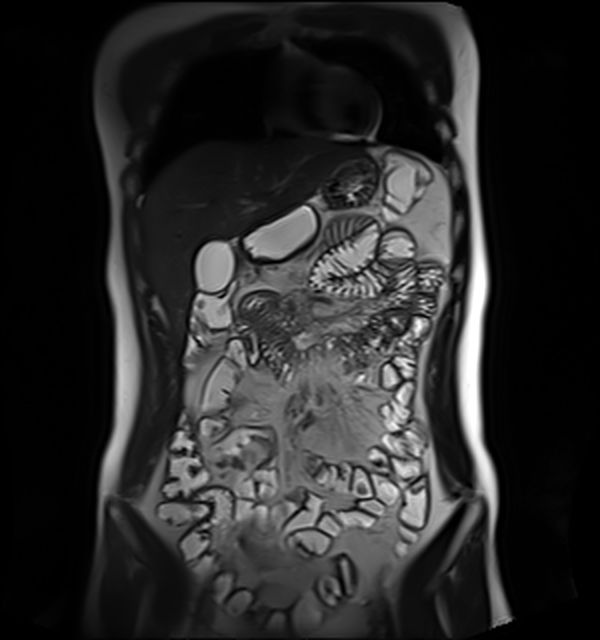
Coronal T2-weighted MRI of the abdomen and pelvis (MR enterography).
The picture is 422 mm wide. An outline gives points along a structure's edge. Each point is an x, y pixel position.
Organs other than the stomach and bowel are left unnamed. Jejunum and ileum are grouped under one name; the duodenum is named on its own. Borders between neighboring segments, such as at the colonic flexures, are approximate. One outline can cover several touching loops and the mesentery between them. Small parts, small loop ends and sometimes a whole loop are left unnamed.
Bowel segments:
- Stomach: outline 304,202 317,210 321,220 313,245 277,265 254,265 242,259 238,238 246,230; outline 360,154 369,154 381,168 377,191 365,205 330,209 322,197 324,184 346,160
- Small intestine: outline 350,214 367,214 382,228 401,226 409,230 417,244 415,259 418,262 435,260 445,270 445,279 437,296 437,311 431,320 431,331 421,344 415,376 417,389 413,398 413,417 419,422 427,442 421,456 423,467 415,479 401,488 399,499 371,527 346,527 333,540 325,555 302,555 290,549 280,530 273,527 262,531 253,523 234,523 211,528 211,547 219,554 223,565 235,572 235,585 250,590 271,586 282,606 289,606 300,596 313,596 314,582 322,576 333,576 337,580 341,601 325,610 323,621 315,629 305,633 268,633 245,615 226,613 212,599 210,586 192,575 178,551 178,538 190,524 170,525 156,515 156,506 178,494 189,494 206,482 233,488 256,466 270,459 268,444 252,441 241,450 241,463 237,467 224,461 224,452 202,437 196,427 202,415 202,386 234,333 236,306 244,294 252,290 275,290 295,296 294,292 301,290 313,298 309,310 313,314 312,320 335,318 340,314 347,316 362,303 318,295 308,289 308,272 324,249 322,240 328,222 336,216, excluding the area inside outline 324,324 353,324 359,326 359,329 343,333 324,333 319,337 312,335 308,329 308,326 and outline 326,354 339,354 350,368 365,368 376,354 385,358 377,370 377,385 391,392 391,399 377,408 385,431 379,436 379,443 368,447 365,452 371,467 351,461 330,463 317,453 310,453 305,460 305,471 311,479 332,492 349,494 353,498 351,507 324,509 322,496 305,487 298,487 293,495 270,505 268,500 278,493 280,487 274,430 269,425 232,427 232,394 246,368 267,368 278,382 291,384 304,364
- Cecum: outline 174,456 193,462 194,476 205,468 209,472 209,481 189,493 178,493 171,499 166,499 168,494 164,491 164,478 168,477 166,468 170,458
- Ascending colon: outline 186,412 193,416 197,428 201,454 199,465 179,455 168,459 170,436 176,429 178,420; outline 232,278 237,280 233,323 213,342 207,357 193,369 188,369 182,363 182,352 192,298 196,292 219,292
- Transverse colon: outline 388,150 417,156 433,172 433,181 425,188 423,197 393,223 386,223 380,217 384,195 382,156
- Sigmoid colon: outline 338,554 347,554 357,568 359,587 353,597 344,597 342,593 334,565 334,556; outline 426,474 429,476 431,488 429,521 421,530 419,539 409,546 407,553 398,557 394,553 394,544 398,541 400,524 396,514 402,501 402,492 418,476